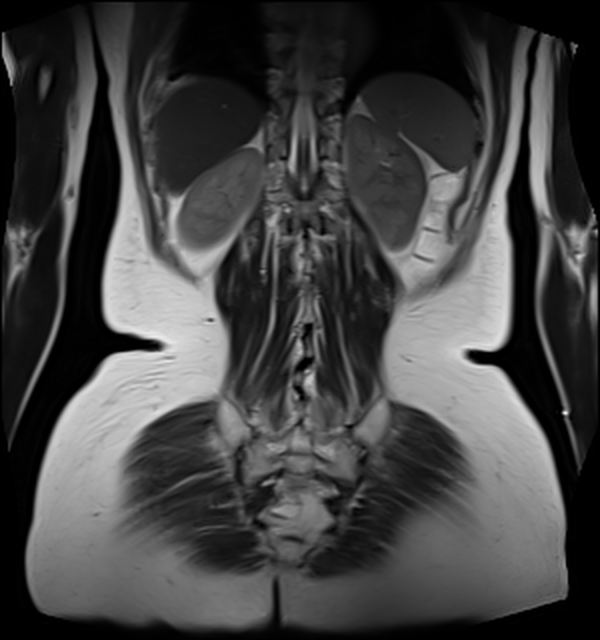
Coronal T2-weighted MRI of the abdomen and pelvis (MR enterography).
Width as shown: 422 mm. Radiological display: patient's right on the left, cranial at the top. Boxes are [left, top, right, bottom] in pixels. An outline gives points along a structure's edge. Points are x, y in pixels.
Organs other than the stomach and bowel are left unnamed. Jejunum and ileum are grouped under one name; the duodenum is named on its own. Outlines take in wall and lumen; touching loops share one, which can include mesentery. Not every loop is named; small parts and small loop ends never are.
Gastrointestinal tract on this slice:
- Descending colon: outline 440,172 459,178 457,193 443,208 447,218 447,245 429,273 406,275 406,258 412,253 422,218 434,209 434,204 430,201 428,182 430,176
- Rectum: box [268, 498, 299, 519]